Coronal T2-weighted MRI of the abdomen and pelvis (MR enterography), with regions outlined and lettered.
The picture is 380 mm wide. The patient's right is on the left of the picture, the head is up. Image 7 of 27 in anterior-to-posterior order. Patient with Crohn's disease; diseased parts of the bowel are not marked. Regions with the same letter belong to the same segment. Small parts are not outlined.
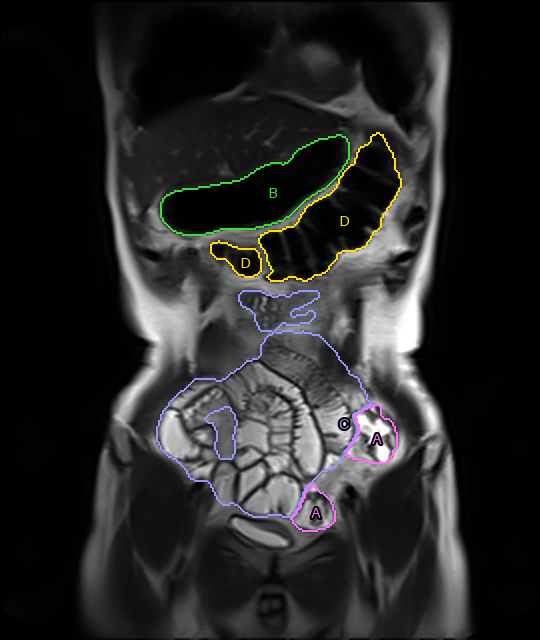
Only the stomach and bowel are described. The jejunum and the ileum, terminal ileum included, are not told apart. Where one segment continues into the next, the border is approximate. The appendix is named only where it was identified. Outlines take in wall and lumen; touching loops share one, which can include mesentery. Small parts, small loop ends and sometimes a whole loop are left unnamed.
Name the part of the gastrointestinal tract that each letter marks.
A: sigmoid colon
B: stomach
C: small bowel
D: transverse colon